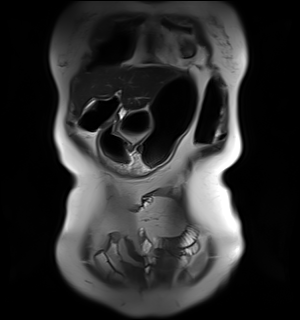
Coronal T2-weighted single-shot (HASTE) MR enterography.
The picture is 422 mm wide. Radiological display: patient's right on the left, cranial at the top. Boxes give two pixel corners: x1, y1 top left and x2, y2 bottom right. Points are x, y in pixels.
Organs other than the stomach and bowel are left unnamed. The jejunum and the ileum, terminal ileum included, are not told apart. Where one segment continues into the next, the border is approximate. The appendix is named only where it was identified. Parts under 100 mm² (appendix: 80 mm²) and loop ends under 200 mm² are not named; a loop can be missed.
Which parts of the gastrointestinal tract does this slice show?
This slice shows the stomach on both sides of the midline, the duodenum on the patient's right, the jejunum/ileum on both sides of the midline, the transverse colon on both sides of the midline and the sigmoid colon on the patient's left.
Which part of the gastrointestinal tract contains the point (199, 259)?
Sigmoid colon.
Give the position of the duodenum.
Box x1=116 y1=107 x2=126 y2=119.
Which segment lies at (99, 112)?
Transverse colon.
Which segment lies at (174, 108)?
Stomach.